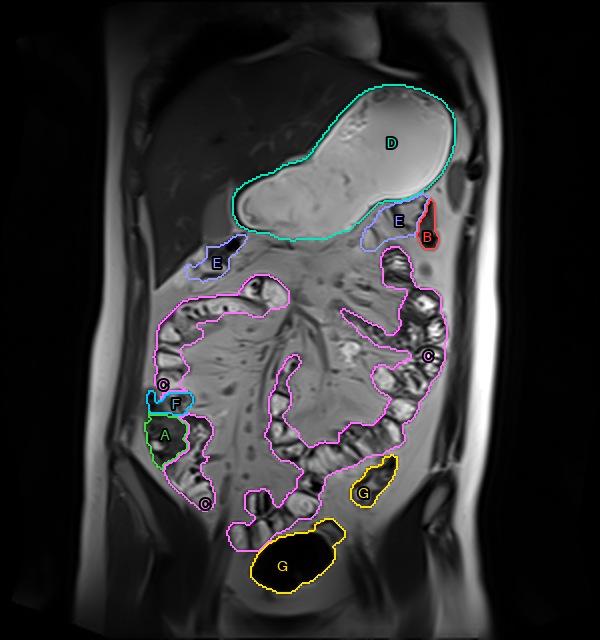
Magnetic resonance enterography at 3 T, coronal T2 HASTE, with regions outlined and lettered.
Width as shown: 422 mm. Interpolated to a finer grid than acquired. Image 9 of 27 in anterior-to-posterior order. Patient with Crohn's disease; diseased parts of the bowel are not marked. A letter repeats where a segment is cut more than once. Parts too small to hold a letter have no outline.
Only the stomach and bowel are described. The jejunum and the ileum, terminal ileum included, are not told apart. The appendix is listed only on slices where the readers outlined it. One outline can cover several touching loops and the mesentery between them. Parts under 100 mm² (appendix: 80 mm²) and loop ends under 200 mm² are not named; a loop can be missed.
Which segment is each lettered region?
A: cecum
B: descending colon
C: small intestine
D: stomach
E: transverse colon
F: ascending colon
G: sigmoid colon